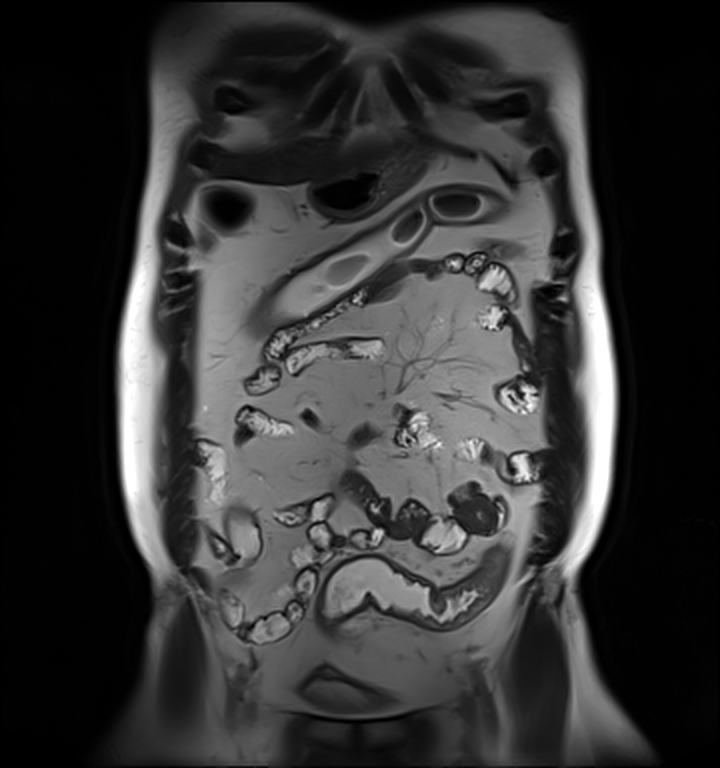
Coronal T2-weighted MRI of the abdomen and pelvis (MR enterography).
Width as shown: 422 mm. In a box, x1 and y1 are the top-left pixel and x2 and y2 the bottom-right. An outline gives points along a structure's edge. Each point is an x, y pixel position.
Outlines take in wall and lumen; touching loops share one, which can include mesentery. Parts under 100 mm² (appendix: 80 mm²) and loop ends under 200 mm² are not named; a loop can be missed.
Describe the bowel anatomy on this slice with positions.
Seen on this image: the stomach on both sides of the midline, the small intestine on both sides of the midline, the transverse colon on both sides of the midline and the sigmoid colon.
Stomach: outline 418,144 433,150 425,173 373,215 338,223 318,213 310,203 308,196 316,184 352,168 381,166 390,156.
The small intestine appears in 6 parts: box x1=194 y1=436 x2=229 y2=503; outline 346,468 359,470 378,494 389,498 394,510 404,500 415,498 434,514 449,514 448,494 460,484 475,480 486,494 505,498 509,519 495,535 472,535 467,545 453,555 432,555 407,539 386,539 377,549 347,559 330,559 317,572 319,589 313,592 303,619 287,637 267,645 242,641 220,617 218,592 228,568 210,553 208,532 222,529 222,516 230,504 255,512 263,551 241,572 235,593 250,620 279,610 290,597 288,588 296,573 290,552 306,543 306,526 280,525 272,514 276,508 331,492, excluding the area inside outline 342,500 357,506 369,525 338,531 330,520; box x1=232 y1=404 x2=295 y2=445; outline 486,240 507,240 521,248 517,257 504,259 503,263 517,282 519,303 515,315 531,344 533,367 541,382 541,403 537,411 518,415 504,409 494,399 494,386 519,374 520,362 509,329 486,331 478,325 476,316 493,304 494,298 480,291 474,280 463,273 442,273 435,279 428,279 421,273 404,271 393,278 401,278 395,297 354,305 329,323 318,323 299,338 299,343 305,344 344,336 377,336 385,344 383,359 324,359 312,363 299,375 284,371 279,385 265,395 248,395 244,391 242,380 262,363 262,348 270,334 313,322 332,306 357,294 366,280 398,262 413,262 420,258 437,260 452,252 469,254 479,250; box x1=394 y1=404 x2=443 y2=451; outline 472,436 483,438 504,454 514,450 541,452 545,458 541,479 537,483 512,487 496,475 493,467 460,457 458,444.
The transverse colon lies in 2 separate regions: box x1=198 y1=184 x2=257 y2=249; outline 454,182 487,186 499,192 509,202 509,211 491,223 434,225 413,253 366,279 361,289 319,317 307,323 276,327 261,337 250,331 250,312 280,276 381,222 420,192.
The sigmoid colon lies at outline 496,544 505,544 511,550 505,583 481,615 455,629 430,631 370,607 350,615 339,626 337,637 328,637 314,619 314,604 326,576 344,560 381,554 441,590 471,574 486,550.